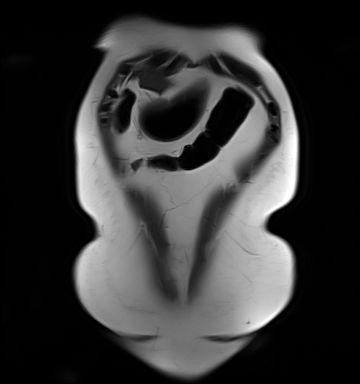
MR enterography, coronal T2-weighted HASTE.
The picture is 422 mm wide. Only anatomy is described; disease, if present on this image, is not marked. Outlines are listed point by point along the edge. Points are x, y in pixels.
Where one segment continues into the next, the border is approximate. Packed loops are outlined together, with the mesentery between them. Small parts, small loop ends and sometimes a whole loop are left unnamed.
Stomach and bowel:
- Stomach: outline (202, 80) (207, 80) (208, 82) (207, 105) (201, 119) (190, 131) (178, 140) (169, 142) (156, 141) (145, 135) (138, 125) (138, 115) (145, 102) (155, 97) (172, 98) (197, 81)
- Transverse colon: outline (123, 89) (130, 89) (133, 91) (136, 101) (132, 106) (129, 128) (125, 132) (117, 132) (112, 126) (111, 111) (118, 103) (120, 93); outline (232, 84) (244, 86) (248, 89) (255, 96) (255, 104) (244, 119) (237, 134) (229, 140) (228, 144) (219, 152) (218, 156) (203, 164) (198, 169) (189, 172) (167, 171) (147, 165) (147, 158) (156, 155) (174, 157) (180, 154) (185, 144) (190, 145) (197, 134) (204, 129) (209, 117) (208, 113) (220, 97) (223, 86)